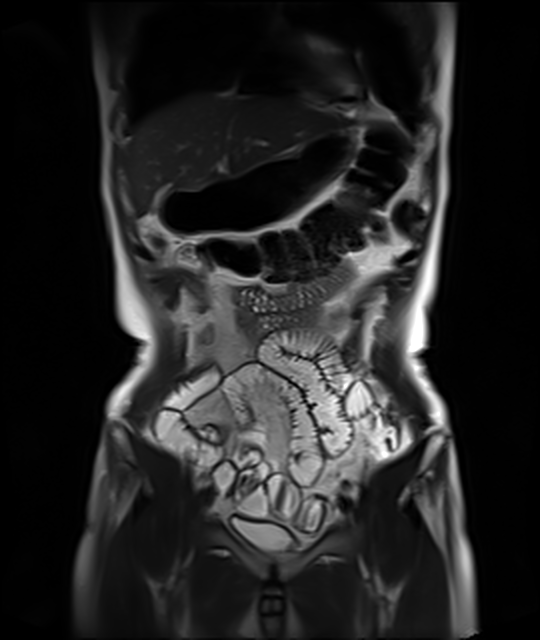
Bowel MRI (enterography), T2-weighted, coronal plane.
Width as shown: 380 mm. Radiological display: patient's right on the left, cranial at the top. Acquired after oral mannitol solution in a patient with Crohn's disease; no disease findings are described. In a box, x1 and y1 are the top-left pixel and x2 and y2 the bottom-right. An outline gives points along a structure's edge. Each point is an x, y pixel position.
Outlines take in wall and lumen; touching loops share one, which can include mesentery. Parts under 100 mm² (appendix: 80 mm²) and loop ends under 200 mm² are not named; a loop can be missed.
The stomach occupies outline 334,132 347,134 353,140 353,159 333,181 287,219 255,231 199,235 172,233 160,221 160,204 168,192 199,190 220,178 245,174 264,162 293,154 308,142.
The small intestine (jejunum and ileum) lies in 2 separate regions: outline 340,254 353,266 355,275 323,307 337,304 343,312 343,325 333,332 336,344 341,344 350,334 359,336 365,366 361,375 383,409 355,428 349,449 325,464 317,481 301,492 301,501 289,519 246,517 234,509 229,499 218,495 207,473 196,471 191,463 168,453 154,439 150,431 152,418 166,394 194,366 211,360 227,374 254,359 256,340 248,337 236,323 236,306 230,297 234,286 259,284 268,292 277,292 280,284 276,282 305,274 314,262, excluding the area inside outline 262,384 271,384 277,390 289,414 287,453 283,459 266,457 264,446 268,436 256,425 254,410 246,399 248,392 and outline 214,392 219,392 225,400 237,426 235,441 229,453 226,442 230,437 230,430 225,425 208,421 196,427 186,419 186,412 192,406; box x1=372 y1=218 x2=389 y2=247.
The transverse colon lies at outline 376,122 395,126 411,153 407,160 407,179 381,212 383,217 371,224 371,235 367,236 363,249 326,255 314,261 309,271 275,283 268,283 261,275 242,277 216,265 205,272 205,277 209,278 209,293 199,297 186,293 176,261 176,252 182,246 199,244 206,238 255,242 266,230 297,228 314,206 333,198 342,189 346,170 354,165 356,154 364,147 364,132.
The descending colon lies at box x1=390 y1=198 x2=415 y2=229.
Sigmoid colon, 2 separate parts: box x1=290 y1=494 x2=331 y2=533; box x1=362 y1=412 x2=401 y2=459.